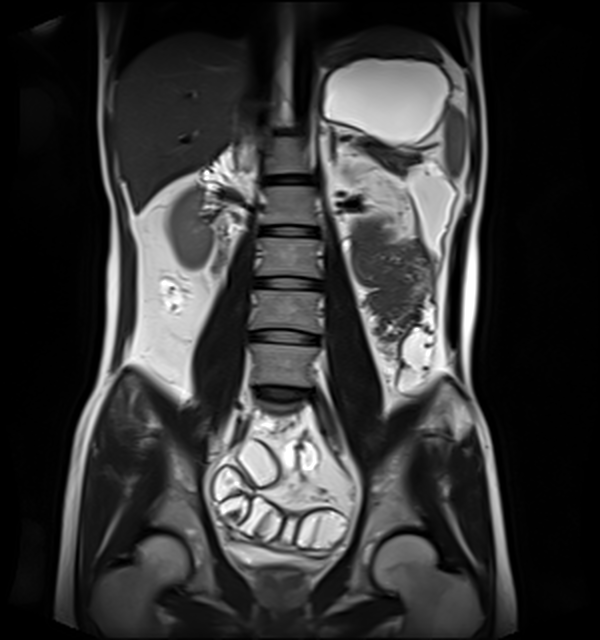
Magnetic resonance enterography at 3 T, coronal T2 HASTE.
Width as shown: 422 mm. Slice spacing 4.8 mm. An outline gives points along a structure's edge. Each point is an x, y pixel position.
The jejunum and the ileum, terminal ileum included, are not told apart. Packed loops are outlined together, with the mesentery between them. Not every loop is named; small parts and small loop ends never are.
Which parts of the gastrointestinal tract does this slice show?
This slice shows the stomach to the left of the midline, the duodenum to the right of the midline, the small bowel on both sides of the midline, the ascending colon to the right of the midline, the descending colon to the left of the midline and the sigmoid colon on both sides of the midline.
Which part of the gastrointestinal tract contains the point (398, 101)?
Stomach.
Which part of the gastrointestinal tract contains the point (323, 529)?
Sigmoid colon.
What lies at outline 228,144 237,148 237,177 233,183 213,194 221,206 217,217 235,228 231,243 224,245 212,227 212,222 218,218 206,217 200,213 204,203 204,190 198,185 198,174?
Duodenum.
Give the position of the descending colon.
Outline 420,164 437,164 455,184 457,201 445,234 441,269 435,280 437,325 431,365 423,389 406,397 394,387 398,342 416,321 416,306 430,283 430,262 416,239 412,202 402,189 404,176.
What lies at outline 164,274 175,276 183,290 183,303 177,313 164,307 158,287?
Ascending colon.